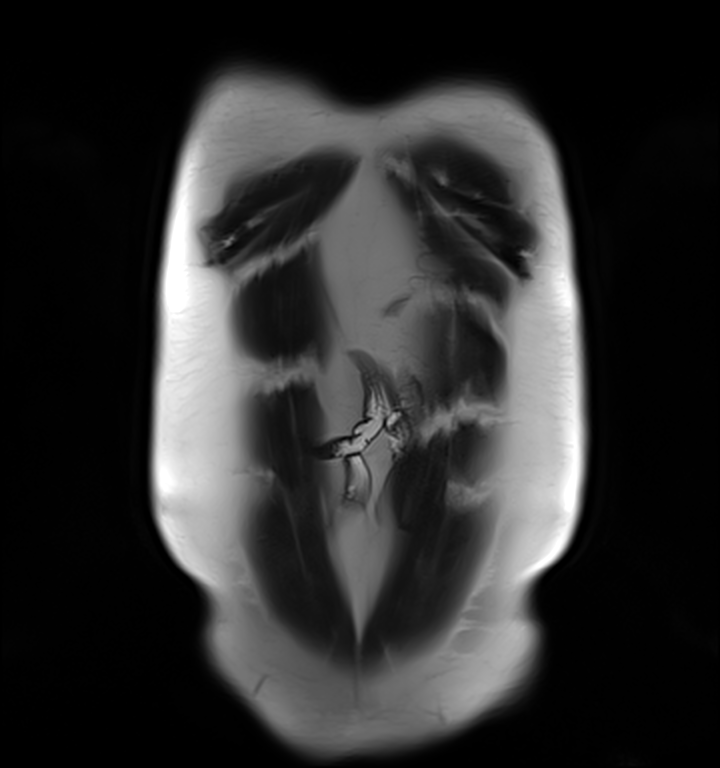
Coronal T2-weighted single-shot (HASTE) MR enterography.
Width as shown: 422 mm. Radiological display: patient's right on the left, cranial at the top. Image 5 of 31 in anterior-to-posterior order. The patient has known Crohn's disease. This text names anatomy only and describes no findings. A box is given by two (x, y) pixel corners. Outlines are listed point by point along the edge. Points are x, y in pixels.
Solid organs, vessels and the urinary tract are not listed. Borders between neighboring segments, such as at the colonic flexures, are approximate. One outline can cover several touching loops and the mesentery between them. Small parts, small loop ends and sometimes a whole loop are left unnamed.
The slice passes through the jejunum/ileum on both sides of the midline.
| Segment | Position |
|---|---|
| jejunum/ileum | outline (354, 352) (365, 352) (392, 376) (415, 376) (429, 406) (427, 417) (417, 426) (417, 449) (397, 485) (390, 485) (394, 452) (388, 434) (380, 433) (363, 450) (371, 470) (371, 493) (363, 505) (344, 501) (346, 472) (341, 459) (310, 455) (312, 448) (321, 448) (338, 436) (349, 434) (362, 417) (364, 388) (352, 359) |